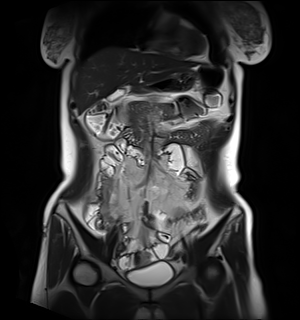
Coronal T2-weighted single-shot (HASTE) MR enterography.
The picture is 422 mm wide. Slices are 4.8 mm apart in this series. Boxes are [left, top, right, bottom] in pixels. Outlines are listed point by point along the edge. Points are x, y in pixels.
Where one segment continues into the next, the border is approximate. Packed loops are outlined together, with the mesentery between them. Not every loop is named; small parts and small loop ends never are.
The slice passes through the stomach, the small intestine (jejunum and ileum) on both sides, the transverse colon on both sides and the sigmoid colon on the left side.
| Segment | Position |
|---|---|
| stomach | outline 187,69 194,70 197,73 195,82 188,90 174,93 150,91 145,94 134,93 132,91 133,88 140,83 146,85 153,84 168,78 175,77 183,70 |
| small intestine (jejunum and ileum) | outline 134,101 149,104 151,106 151,108 147,111 149,114 147,131 142,135 140,142 141,147 146,155 146,163 139,167 133,157 125,155 123,160 125,163 124,169 120,172 118,170 119,166 115,167 115,172 111,177 112,187 107,203 107,207 114,223 110,224 104,232 98,231 92,229 84,220 83,208 88,202 89,197 95,191 96,176 99,171 99,160 104,154 104,146 107,144 114,144 116,140 122,136 122,128 132,124 132,121 128,116 128,105; outline 158,209 167,214 168,220 178,222 178,229 174,232 168,243 169,250 167,256 163,259 138,265 131,269 121,268 118,265 117,247 122,241 123,233 119,225 124,222 128,223 126,235 136,241 139,228 143,223 141,218 145,217 149,213 154,215, excluding the area inside outline 146,227 147,227 150,229 152,229 153,230 155,230 154,237 157,240 157,241 156,240 150,241 149,231; outline 203,120 212,120 213,126 206,153 202,159 203,174 196,184 197,197 195,200 190,201 184,196 190,185 190,182 180,180 173,171 169,170 167,167 168,155 162,154 159,157 157,157 151,151 151,146 153,143 153,134 157,132 166,133 179,129 191,129; box [183, 205, 205, 224] |
| transverse colon | box [84, 102, 124, 140]; outline 203,65 207,65 212,68 220,68 223,72 222,81 217,89 222,96 221,104 216,108 209,108 206,114 201,117 184,122 181,121 177,124 171,124 164,120 162,111 155,105 157,103 171,103 182,95 188,95 197,101 202,101 202,91 199,87 198,81 199,67 |
| sigmoid colon | outline 182,238 184,238 184,245 180,251 178,257 174,260 171,260 171,258 168,256 170,248; outline 206,216 207,222 206,227 195,236 187,235 187,234 194,227 195,227 197,224 201,223 205,220 |